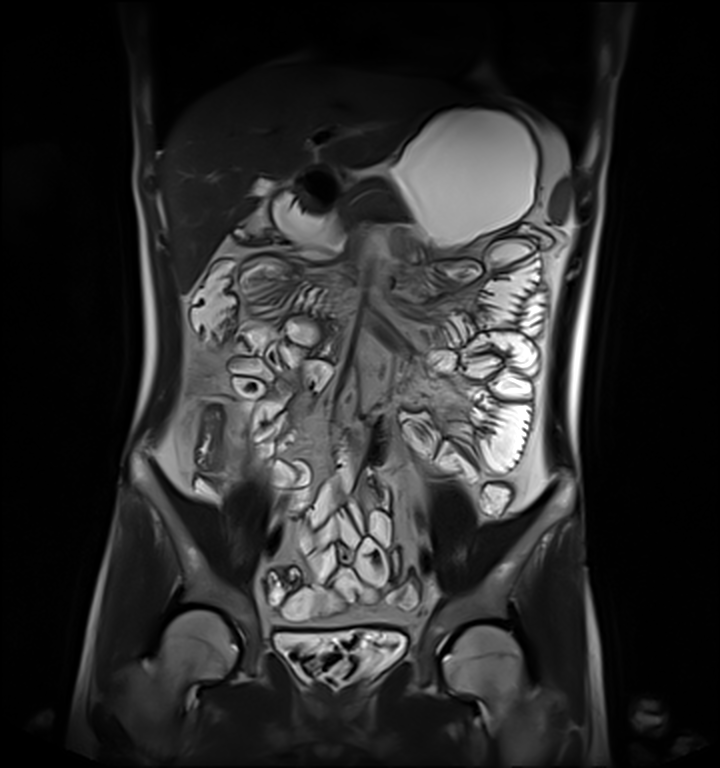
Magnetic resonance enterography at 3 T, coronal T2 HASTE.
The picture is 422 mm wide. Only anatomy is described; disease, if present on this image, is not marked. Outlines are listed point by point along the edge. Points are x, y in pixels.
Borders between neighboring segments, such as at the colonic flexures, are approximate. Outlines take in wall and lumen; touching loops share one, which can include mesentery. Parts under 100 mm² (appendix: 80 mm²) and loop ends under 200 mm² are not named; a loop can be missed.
{"stomach": "outline 280,188 295,188 310,200 337,210 339,225 347,234 347,247 337,259 329,263 304,261 278,239 268,217 268,200; outline 452,104 501,106 521,116 533,128 541,146 541,181 533,209 513,229 486,235 467,247 428,249 420,247 411,233 394,231 396,224 405,222 408,216 388,177 388,166 430,114", "duodenum": "outline 396,230 403,232 427,254 425,263 411,273 404,271 401,257 396,259 390,253 390,236", "jejunum/ileum": "outline 206,402 221,402 227,408 223,444 227,465 221,474 223,485 217,499 198,497 192,489 192,476 196,471 194,444 200,408; outline 252,252 265,252 268,256 270,252 279,252 297,264 312,282 329,280 334,274 343,280 341,291 331,296 329,307 321,314 326,320 331,318 327,323 333,326 335,375 321,393 314,395 300,389 289,402 287,413 295,441 283,457 303,458 311,466 311,491 315,492 334,471 334,448 347,430 361,458 361,467 375,468 379,483 391,490 393,545 387,550 385,574 391,589 371,605 346,605 303,623 286,621 266,603 262,578 268,568 297,564 305,570 306,564 286,513 286,498 272,487 266,470 254,459 252,442 246,433 248,410 232,391 226,369 230,344 242,324 256,319 246,296 238,289 238,268, excluding the area inside outline 360,484 373,496 375,505 371,509 364,509 354,497 354,492; outline 500,236 521,236 537,244 541,277 549,290 549,313 537,338 541,367 533,380 533,423 523,457 507,473 482,473 477,481 466,481 440,475 429,463 412,455 400,437 396,410 400,406 425,406 436,416 443,416 450,410 470,407 466,397 468,380 459,373 430,375 424,356 434,345 436,330 446,314 469,310 488,274 431,303 398,299 388,282 394,276 407,278 440,258 477,258 479,262 482,248", "ascending colon": "outline 222,254 229,254 235,260 231,291 239,300 237,323 241,327 231,343 210,345 202,341 188,323 190,298 208,273 210,264", "transverse colon": "outline 522,222 547,230 555,238 555,245 547,251 540,251 538,244 527,235 506,233", "descending colon": "outline 486,480 509,480 515,486 515,499 501,517 494,517 489,511 484,515 480,511 478,496 480,486", "sigmoid colon": "outline 380,414 385,414 383,431 389,440 389,453 383,463 366,469 360,460 366,451 370,426; outline 394,544 403,546 401,579 405,580 412,568 421,574 419,603 409,609 384,603 388,590 396,587 386,579 388,550"}